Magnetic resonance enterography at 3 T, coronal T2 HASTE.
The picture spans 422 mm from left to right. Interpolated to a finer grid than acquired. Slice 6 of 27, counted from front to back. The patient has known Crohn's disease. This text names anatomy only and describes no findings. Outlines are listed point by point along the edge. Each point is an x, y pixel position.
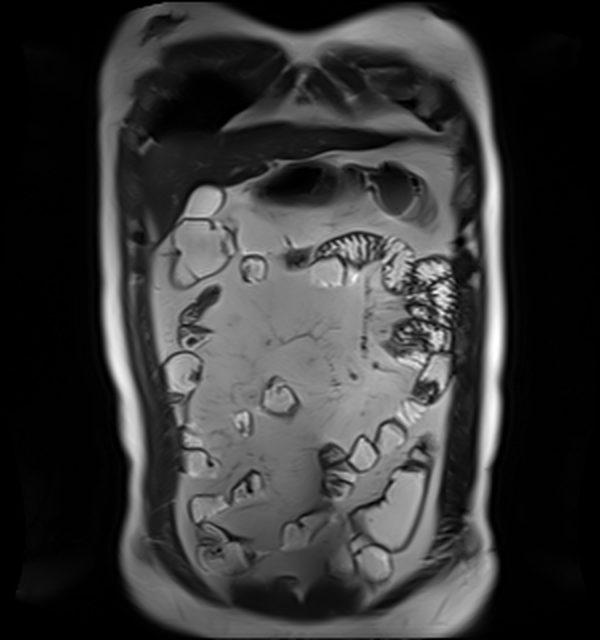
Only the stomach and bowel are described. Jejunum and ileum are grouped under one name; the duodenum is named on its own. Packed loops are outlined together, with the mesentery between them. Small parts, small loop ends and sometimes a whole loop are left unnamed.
This slice shows the stomach, the small intestine (jejunum and ileum) on both sides of the midline, the ascending colon on the patient's right, the transverse colon on both sides of the midline, the descending colon on the patient's left and the sigmoid colon on the patient's left.
{"stomach": "outline (308, 160) (321, 160) (341, 170) (337, 189) (325, 205) (268, 205) (250, 199) (248, 188) (256, 180) (277, 172) (286, 164)", "small intestine (jejunum and ileum)": "outline (212, 284) (219, 288) (219, 297) (193, 324) (205, 326) (213, 333) (203, 345) (193, 350) (203, 360) (203, 373) (189, 398) (187, 411) (189, 421) (195, 424) (195, 433) (201, 438) (207, 453) (219, 462) (219, 469) (215, 477) (188, 477) (178, 465) (178, 428) (168, 401) (162, 364) (170, 354) (182, 349) (176, 341) (178, 314); outline (248, 470) (257, 470) (263, 476) (263, 493) (243, 505) (228, 507) (213, 521) (234, 536) (251, 540) (265, 553) (245, 573) (206, 573) (196, 563) (198, 540) (196, 528) (186, 511) (186, 502) (192, 494) (227, 494); outline (240, 410) (249, 410) (253, 416) (253, 429) (247, 437) (242, 437) (232, 425) (232, 416); outline (254, 254) (267, 260) (267, 275) (257, 283) (244, 283) (238, 275) (240, 258); outline (272, 376) (283, 378) (297, 394) (301, 405) (293, 417) (256, 413) (260, 394); outline (354, 230) (395, 236) (411, 246) (418, 258) (441, 254) (451, 260) (457, 280) (453, 369) (445, 393) (423, 412) (419, 421) (407, 428) (405, 443) (382, 455) (369, 471) (357, 478) (351, 495) (335, 504) (335, 513) (346, 528) (353, 526) (370, 544) (385, 550) (393, 560) (393, 573) (389, 579) (375, 585) (355, 573) (332, 573) (326, 565) (326, 554) (317, 545) (295, 551) (280, 549) (282, 526) (326, 501) (320, 489) (322, 468) (318, 463) (318, 450) (328, 442) (347, 450) (360, 434) (373, 438) (378, 424) (393, 416) (400, 402) (410, 395) (418, 375) (415, 369) (392, 357) (382, 345) (390, 337) (392, 326) (407, 318) (408, 314) (404, 309) (404, 298) (384, 289) (381, 261) (366, 263) (355, 283) (339, 287) (316, 287) (308, 281) (305, 267) (286, 267) (284, 258) (288, 252) (315, 250) (322, 242)", "ascending colon": "outline (174, 254) (181, 258) (185, 269) (192, 276) (197, 276) (197, 283) (193, 287) (176, 289) (170, 285) (168, 270)", "transverse colon": "outline (234, 204) (247, 206) (275, 222) (282, 230) (303, 232) (313, 238) (313, 243) (307, 249) (290, 249) (283, 255) (264, 253) (262, 257) (257, 253) (236, 253) (219, 273) (198, 283) (198, 276) (192, 275) (182, 258) (172, 251) (172, 230) (182, 218) (207, 216) (223, 220) (225, 227) (233, 232) (236, 224) (226, 217) (226, 210); outline (386, 160) (397, 162) (421, 176) (415, 192) (417, 195) (409, 202) (407, 211) (399, 217) (386, 213) (367, 189) (353, 201) (339, 207) (326, 207) (338, 189) (340, 172) (346, 162) (375, 168)", "descending colon": "outline (422, 180) (429, 184) (429, 191) (437, 202) (439, 223) (435, 231) (424, 231) (421, 225) (400, 219) (410, 209) (410, 202) (416, 199)", "sigmoid colon": "outline (424, 434) (433, 438) (433, 469) (423, 517) (407, 549) (390, 555) (385, 549) (370, 543) (350, 523) (348, 514) (356, 506) (380, 497) (388, 474) (408, 457) (408, 450) (414, 444) (417, 446) (420, 443) (418, 438)"}